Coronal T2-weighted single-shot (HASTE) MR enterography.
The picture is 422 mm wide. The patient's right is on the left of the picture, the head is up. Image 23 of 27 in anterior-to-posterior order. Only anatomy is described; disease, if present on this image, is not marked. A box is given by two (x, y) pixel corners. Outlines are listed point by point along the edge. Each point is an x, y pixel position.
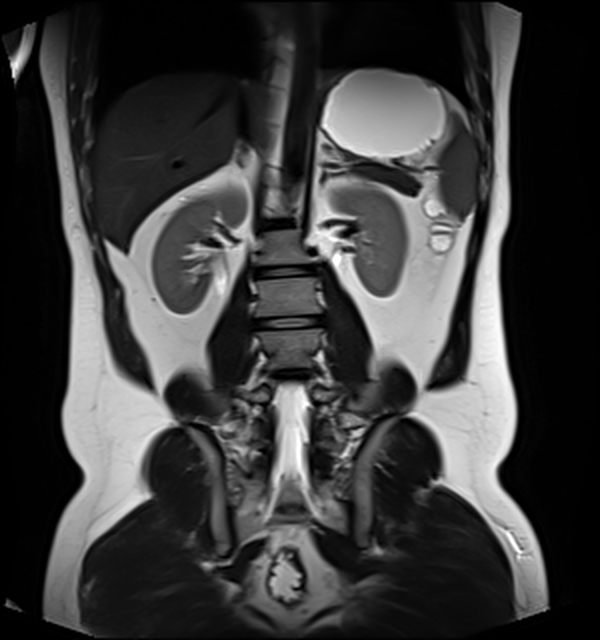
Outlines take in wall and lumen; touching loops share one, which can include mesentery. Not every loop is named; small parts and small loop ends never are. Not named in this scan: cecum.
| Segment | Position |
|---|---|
| stomach | box (318, 66)-(447, 161) |
| descending colon | box (422, 196)-(459, 257) |
| rectum | box (266, 546)-(307, 609) |